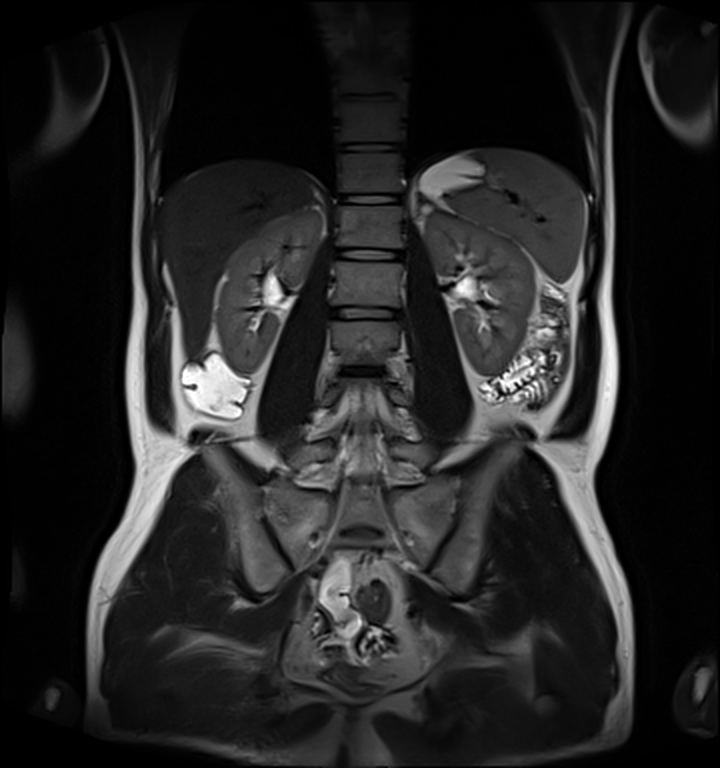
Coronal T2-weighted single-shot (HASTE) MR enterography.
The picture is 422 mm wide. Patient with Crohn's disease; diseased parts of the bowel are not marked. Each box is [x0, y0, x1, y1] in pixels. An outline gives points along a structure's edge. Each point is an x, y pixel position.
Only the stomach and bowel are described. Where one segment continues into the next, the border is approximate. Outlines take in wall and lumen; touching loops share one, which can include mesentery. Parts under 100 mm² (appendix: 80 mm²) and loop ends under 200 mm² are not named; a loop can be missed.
The stomach lies at box [418, 152, 487, 199].
The small intestine lies in 2 separate regions: outline 336,562 349,568 349,597 365,621 383,626 397,636 397,651 393,655 360,663 349,645 345,646 345,653 333,657 316,647 310,635 310,618 318,584; outline 542,314 549,314 555,320 555,349 561,354 559,363 549,368 547,393 525,405 509,401 492,405 484,401 478,389 480,382 501,372 520,350 534,341 532,330.
The ascending colon occupies box [180, 350, 251, 423].
The descending colon occupies outline 544,282 563,288 569,300 569,367 553,401 545,409 530,413 524,406 541,400 548,393 548,374 562,359 556,347 556,318 540,311 540,292.
Rectum, 2 separate parts: box [320, 662, 381, 699]; box [354, 578, 391, 625].